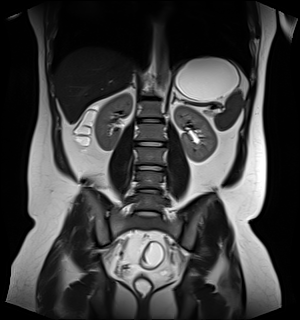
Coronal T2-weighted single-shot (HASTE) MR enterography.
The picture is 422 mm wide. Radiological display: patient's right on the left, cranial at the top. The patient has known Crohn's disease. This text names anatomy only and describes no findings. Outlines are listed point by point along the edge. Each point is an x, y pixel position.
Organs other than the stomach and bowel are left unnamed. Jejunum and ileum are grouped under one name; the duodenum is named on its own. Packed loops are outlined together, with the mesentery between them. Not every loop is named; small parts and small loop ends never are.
This slice shows the stomach to the left of the midline, the ascending colon to the right of the midline, the sigmoid colon and the rectum.
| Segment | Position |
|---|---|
| stomach | outline (204, 56) (225, 58) (236, 67) (240, 75) (240, 82) (230, 94) (212, 101) (201, 101) (188, 98) (177, 90) (173, 81) (176, 71) (188, 60) |
| ascending colon | outline (86, 109) (96, 110) (97, 114) (91, 127) (91, 133) (89, 136) (90, 143) (85, 148) (86, 149) (84, 151) (82, 151) (79, 149) (81, 146) (74, 139) (73, 129) |
| sigmoid colon | outline (148, 241) (157, 241) (160, 244) (160, 245) (159, 246) (151, 247) (147, 249) (145, 248) (142, 252) (143, 248) (146, 245) |
| rectum | outline (139, 271) (143, 271) (153, 284) (151, 293) (144, 299) (139, 296) (132, 284) (133, 278); outline (158, 241) (164, 247) (164, 260) (159, 266) (153, 269) (145, 269) (139, 264) (139, 259) (145, 249) (147, 250) (151, 248) (159, 247) (161, 244) |